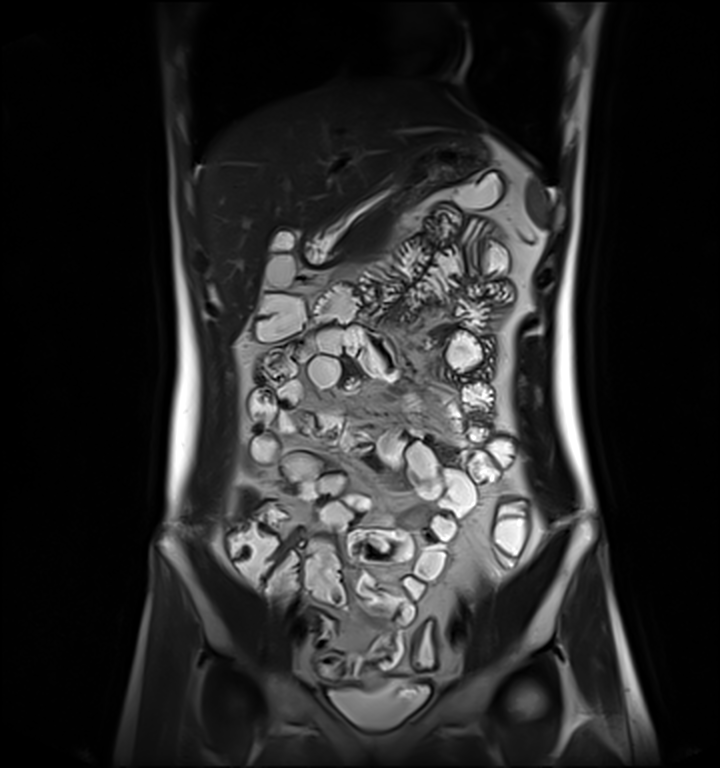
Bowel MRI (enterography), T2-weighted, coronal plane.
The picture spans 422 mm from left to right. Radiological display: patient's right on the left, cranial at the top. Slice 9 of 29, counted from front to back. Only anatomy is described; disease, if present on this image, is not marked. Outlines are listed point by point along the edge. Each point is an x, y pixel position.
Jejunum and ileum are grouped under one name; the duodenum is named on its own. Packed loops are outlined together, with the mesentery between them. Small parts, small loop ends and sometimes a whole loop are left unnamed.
The slice passes through the stomach on both sides, the small intestine on both sides, the cecum on the right side, the ascending colon on the right side, the transverse colon on the left side and the sigmoid colon on the left side.
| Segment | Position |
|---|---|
| stomach | outline (464, 132) (477, 134) (491, 150) (491, 161) (471, 179) (436, 191) (413, 205) (384, 199) (368, 209) (347, 230) (335, 265) (327, 269) (310, 269) (302, 263) (298, 244) (306, 234) (335, 222) (366, 196) (401, 182) (410, 167) (410, 160) (427, 150) (438, 138) |
| small intestine | outline (438, 202) (449, 202) (464, 214) (491, 218) (501, 228) (501, 241) (511, 256) (509, 277) (517, 288) (517, 301) (495, 330) (497, 361) (493, 387) (495, 427) (515, 438) (517, 455) (495, 483) (479, 488) (479, 503) (459, 522) (459, 531) (447, 548) (443, 573) (429, 584) (417, 602) (415, 621) (403, 630) (405, 655) (397, 669) (377, 687) (326, 683) (312, 665) (312, 634) (304, 617) (308, 608) (321, 608) (337, 620) (339, 627) (331, 645) (348, 654) (365, 654) (372, 640) (392, 626) (372, 619) (360, 609) (352, 589) (360, 566) (348, 563) (345, 557) (343, 581) (349, 596) (345, 609) (320, 603) (307, 591) (291, 601) (276, 601) (258, 589) (274, 565) (282, 540) (250, 513) (252, 504) (260, 498) (273, 498) (287, 510) (289, 521) (277, 530) (282, 538) (296, 526) (303, 526) (308, 534) (319, 532) (322, 526) (314, 517) (311, 503) (282, 491) (277, 465) (256, 465) (248, 455) (252, 422) (246, 411) (246, 396) (254, 385) (252, 368) (260, 354) (305, 336) (316, 325) (312, 319) (316, 298) (334, 284) (355, 282) (364, 268) (417, 232) (422, 218), not counting the area inside outline (398, 330) (408, 334) (425, 330) (417, 345) (424, 352) (435, 352) (435, 377) (453, 386) (457, 392) (457, 397) (450, 399) (443, 409) (453, 429) (465, 438) (465, 445) (446, 443) (413, 427) (384, 431) (372, 437) (367, 429) (352, 427) (348, 418) (339, 411) (300, 407) (308, 386) (320, 394) (332, 390) (357, 394) (366, 380) (388, 386) (397, 384) (402, 377) (394, 345) (394, 334), outline (294, 436) (321, 440) (330, 448) (359, 458) (374, 472) (387, 470) (395, 474) (401, 487) (423, 503) (404, 509) (395, 518) (395, 527) (360, 525) (360, 520) (374, 507) (374, 500) (363, 491) (350, 489) (350, 478) (345, 469) (336, 467) (309, 449) (288, 447) (286, 440), outline (414, 528) (417, 528) (417, 531) (419, 532) (419, 535) (421, 536) (421, 539) (423, 540) (423, 543) (421, 545) (418, 545) (418, 542) (416, 541) (416, 536) (412, 533) (412, 530) and outline (384, 564) (409, 564) (409, 571) (397, 580) (397, 589) (386, 587) (372, 571) (374, 566) |
| cecum | outline (238, 502) (281, 540) (273, 555) (261, 558) (261, 565) (241, 573) (232, 567) (222, 549) (222, 522) |
| ascending colon | outline (264, 290) (285, 290) (305, 296) (311, 319) (299, 335) (271, 345) (252, 339) (250, 324) |
| transverse colon | outline (492, 168) (501, 170) (507, 178) (507, 193) (495, 207) (485, 211) (462, 211) (454, 205) (452, 194) (456, 186) |
| sigmoid colon | outline (428, 616) (437, 620) (439, 669) (433, 673) (416, 673) (408, 661) (410, 640) (414, 630); outline (504, 494) (529, 500) (531, 533) (517, 565) (500, 575) (496, 573) (490, 551) (490, 524) (494, 506) |